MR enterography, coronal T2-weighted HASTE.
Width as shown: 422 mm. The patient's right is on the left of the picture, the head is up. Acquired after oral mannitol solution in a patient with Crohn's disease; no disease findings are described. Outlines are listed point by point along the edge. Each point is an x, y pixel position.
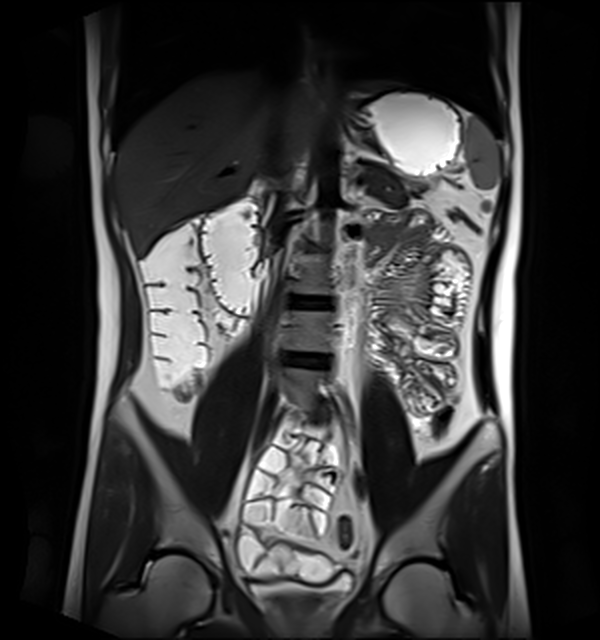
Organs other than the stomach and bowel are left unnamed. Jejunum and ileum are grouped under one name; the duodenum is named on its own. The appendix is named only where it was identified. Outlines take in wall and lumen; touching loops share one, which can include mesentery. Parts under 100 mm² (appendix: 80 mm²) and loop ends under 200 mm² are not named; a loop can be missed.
The slice passes through the stomach on the patient's left, the duodenum on both sides of the midline, the small intestine on both sides of the midline, the appendix on the patient's right, the ascending colon on the patient's right, the transverse colon on the patient's right, the descending colon on the patient's left and the sigmoid colon on the patient's left.
The stomach occupies outline (388, 90) (423, 90) (453, 104) (461, 114) (465, 135) (459, 144) (459, 155) (447, 173) (431, 179) (408, 179) (390, 167) (366, 123) (364, 111) (368, 100).
The duodenum appears in 2 parts: outline (244, 194) (257, 198) (261, 224) (259, 255) (263, 256) (276, 246) (283, 248) (281, 281) (271, 294) (265, 311) (253, 321) (228, 313) (216, 303) (198, 251) (198, 230) (204, 223) (204, 214); outline (370, 208) (381, 208) (390, 212) (415, 212) (417, 215) (405, 223) (388, 223) (375, 219) (370, 221) (366, 217).
Small intestine, 3 separate parts: outline (218, 306) (228, 314) (245, 320) (241, 333) (224, 333) (214, 323) (212, 314); outline (282, 394) (305, 412) (308, 422) (327, 426) (329, 441) (337, 446) (341, 458) (341, 479) (327, 512) (329, 531) (321, 539) (286, 537) (275, 527) (262, 527) (261, 531) (268, 544) (287, 540) (323, 552) (338, 570) (351, 572) (325, 585) (246, 579) (246, 572) (232, 547) (234, 530) (242, 523) (240, 510) (246, 482) (252, 475) (254, 458) (272, 441) (274, 406); outline (418, 208) (425, 208) (456, 244) (467, 248) (475, 273) (469, 288) (467, 309) (457, 332) (457, 369) (463, 378) (463, 393) (459, 401) (446, 403) (423, 415) (412, 415) (394, 382) (381, 369) (370, 367) (364, 359) (368, 345) (366, 314) (370, 305) (366, 268) (368, 238) (372, 233) (366, 226) (370, 222) (405, 224) (418, 215) (412, 211).
Appendix: outline (198, 372) (201, 372) (203, 380) (201, 393) (194, 395) (193, 399) (187, 403) (178, 403) (172, 395) (172, 390) (176, 386) (182, 390) (188, 386) (193, 386) (196, 383) (194, 376).
The ascending colon is seen at outline (144, 258) (193, 260) (203, 268) (197, 289) (201, 292) (199, 307) (207, 324) (205, 343) (211, 350) (211, 357) (209, 363) (193, 376) (195, 383) (185, 389) (176, 385) (164, 393) (158, 387) (148, 361) (148, 320) (142, 280) (136, 269) (136, 262).
The transverse colon is seen at outline (194, 214) (203, 214) (203, 223) (195, 234) (195, 245) (201, 256) (201, 263) (193, 259) (171, 257) (140, 259) (152, 240) (162, 232) (173, 230).
The descending colon appears in 2 parts: outline (446, 404) (457, 406) (453, 410) (453, 421) (441, 439) (430, 437) (430, 418); outline (454, 206) (457, 206) (472, 222) (479, 224) (483, 228) (483, 235) (476, 235) (459, 221) (452, 221) (446, 212).
The sigmoid colon occupies outline (344, 512) (353, 520) (355, 535) (347, 551) (338, 551) (336, 518).